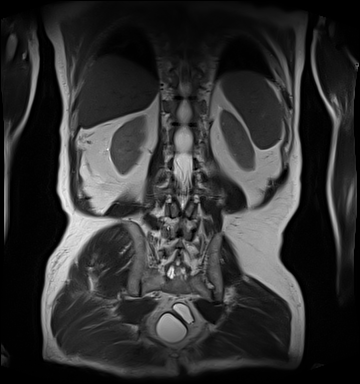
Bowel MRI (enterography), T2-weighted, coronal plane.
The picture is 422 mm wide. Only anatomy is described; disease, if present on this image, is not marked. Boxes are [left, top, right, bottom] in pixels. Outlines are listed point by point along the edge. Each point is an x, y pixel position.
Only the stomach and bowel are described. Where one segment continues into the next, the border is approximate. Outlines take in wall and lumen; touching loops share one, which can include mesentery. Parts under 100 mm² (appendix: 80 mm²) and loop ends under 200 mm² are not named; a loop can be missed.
The slice passes through the sigmoid colon and the rectum.
The sigmoid colon is seen at outline 174,302 183,302 190,308 194,315 194,321 192,323 188,324 170,308 170,306.
The rectum occupies box [154, 311, 188, 343].